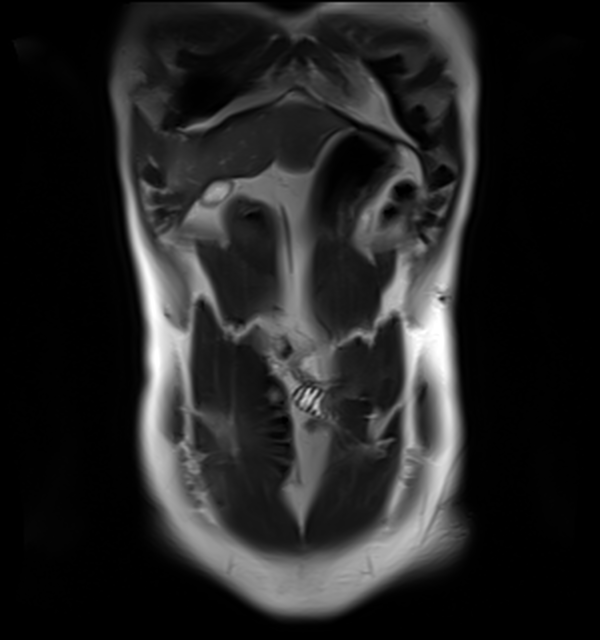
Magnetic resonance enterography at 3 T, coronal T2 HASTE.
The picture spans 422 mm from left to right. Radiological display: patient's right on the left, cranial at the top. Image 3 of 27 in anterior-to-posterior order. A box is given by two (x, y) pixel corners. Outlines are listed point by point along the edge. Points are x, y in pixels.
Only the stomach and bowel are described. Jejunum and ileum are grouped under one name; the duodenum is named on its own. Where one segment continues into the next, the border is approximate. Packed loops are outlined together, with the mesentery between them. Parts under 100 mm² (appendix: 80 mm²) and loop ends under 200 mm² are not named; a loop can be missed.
{"stomach": "box (224, 196)-(277, 249); box (308, 132)-(399, 233)", "small intestine": "outline (198, 306) (209, 308) (215, 327) (227, 332) (236, 342) (250, 326) (263, 332) (265, 365) (281, 386) (291, 432) (291, 465) (281, 489) (275, 493) (262, 491) (240, 467) (238, 412) (208, 409) (194, 393) (194, 336) (190, 314); outline (292, 364) (299, 364) (326, 390) (341, 388) (346, 398) (357, 398) (366, 390) (387, 386) (397, 394) (395, 403) (385, 413) (369, 416) (365, 439) (354, 439) (335, 419) (324, 419) (315, 427) (308, 427) (312, 416) (298, 409) (292, 397) (292, 392) (298, 387) (290, 373)", "transverse colon": "box (378, 178)-(419, 227)"}